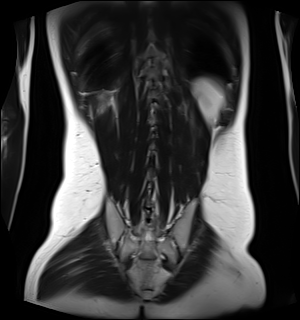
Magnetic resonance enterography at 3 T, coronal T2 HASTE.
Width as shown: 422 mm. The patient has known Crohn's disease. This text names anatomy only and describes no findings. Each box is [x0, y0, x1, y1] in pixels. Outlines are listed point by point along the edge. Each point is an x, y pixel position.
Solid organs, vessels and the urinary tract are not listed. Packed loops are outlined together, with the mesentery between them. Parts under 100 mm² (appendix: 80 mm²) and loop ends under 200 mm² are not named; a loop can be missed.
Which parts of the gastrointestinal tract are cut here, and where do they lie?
None of the segments from stomach to rectum is seen here.